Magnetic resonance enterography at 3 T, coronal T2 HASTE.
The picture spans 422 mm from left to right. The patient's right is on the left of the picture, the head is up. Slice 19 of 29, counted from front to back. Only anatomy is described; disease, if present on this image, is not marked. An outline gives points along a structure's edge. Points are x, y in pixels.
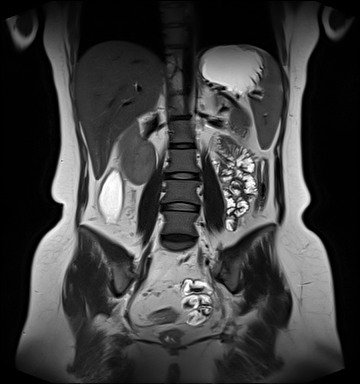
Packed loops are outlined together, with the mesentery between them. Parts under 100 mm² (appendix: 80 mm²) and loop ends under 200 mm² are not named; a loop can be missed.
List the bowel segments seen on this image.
Seen on this image: the stomach to the left of the midline, the small intestine, the ascending colon to the right of the midline, the transverse colon to the right of the midline, the descending colon to the left of the midline, the sigmoid colon and the rectum.
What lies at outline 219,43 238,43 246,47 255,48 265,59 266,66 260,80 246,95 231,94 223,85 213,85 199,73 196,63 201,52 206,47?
Stomach.
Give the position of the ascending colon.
Outline 103,179 124,181 123,207 120,215 113,222 106,222 97,208 98,190.
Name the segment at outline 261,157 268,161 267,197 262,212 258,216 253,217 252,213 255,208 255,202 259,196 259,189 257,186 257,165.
Descending colon.
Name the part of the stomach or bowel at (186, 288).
Small intestine.
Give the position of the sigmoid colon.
Outline 164,308 170,308 175,311 178,314 177,318 168,324 156,324 148,318 148,316 154,311.
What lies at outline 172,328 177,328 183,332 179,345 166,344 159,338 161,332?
Rectum.